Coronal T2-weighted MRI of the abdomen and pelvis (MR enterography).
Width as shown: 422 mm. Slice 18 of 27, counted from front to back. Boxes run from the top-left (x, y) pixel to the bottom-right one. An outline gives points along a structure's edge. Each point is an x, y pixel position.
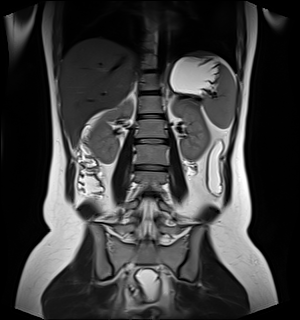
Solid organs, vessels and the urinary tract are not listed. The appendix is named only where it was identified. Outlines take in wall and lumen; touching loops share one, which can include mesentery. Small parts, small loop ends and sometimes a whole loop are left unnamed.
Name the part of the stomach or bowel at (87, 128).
Transverse colon.
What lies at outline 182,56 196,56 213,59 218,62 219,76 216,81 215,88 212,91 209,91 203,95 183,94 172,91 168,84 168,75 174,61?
Stomach.
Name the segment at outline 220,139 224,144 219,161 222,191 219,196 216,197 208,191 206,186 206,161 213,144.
Descending colon.
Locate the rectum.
Outline 159,279 161,280 161,286 158,299 150,303 136,303 135,300 138,290 142,287 150,286; box (143, 307) to (161, 319).
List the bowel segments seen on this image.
The slice passes through the stomach on the patient's left, the small intestine (jejunum and ileum) on both sides of the midline, the ascending colon on the patient's right, the transverse colon on the patient's right, the descending colon on the patient's left, the sigmoid colon and the rectum.